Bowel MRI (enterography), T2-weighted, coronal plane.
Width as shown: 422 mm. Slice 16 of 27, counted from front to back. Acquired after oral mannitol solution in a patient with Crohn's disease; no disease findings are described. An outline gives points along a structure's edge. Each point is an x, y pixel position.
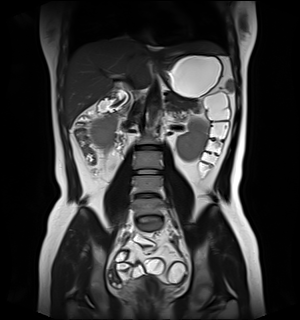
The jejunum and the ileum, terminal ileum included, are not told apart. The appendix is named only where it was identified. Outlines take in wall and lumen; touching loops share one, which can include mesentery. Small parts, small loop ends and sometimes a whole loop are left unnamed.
This slice shows the stomach on the patient's left, the duodenum on the patient's right, the small bowel, the ascending colon on the patient's right, the descending colon on the patient's left and the sigmoid colon.
The stomach is seen at outline 189,54 214,55 220,59 223,66 222,75 217,84 207,93 197,98 180,96 172,91 167,85 167,71 177,59.
The duodenum lies in 2 separate regions: outline 118,89 124,89 127,91 130,96 129,100 120,110 116,112 98,115 96,113 97,103 101,99 109,96; outline 118,130 122,131 126,135 125,145 121,150 118,150 115,145 115,133.
The small bowel lies in 2 separate regions: outline 120,249 128,249 130,251 128,259 132,262 136,260 142,262 143,269 146,273 137,278 130,278 125,281 122,280 117,275 113,262 115,254; outline 146,246 150,247 152,250 151,253 148,255 145,255 142,252 144,247.
The ascending colon lies at outline 89,110 92,110 94,112 86,131 91,147 96,154 98,170 95,173 92,172 90,168 89,170 87,163 84,159 73,135 73,129 76,119.
The descending colon lies at outline 217,91 225,92 229,98 231,110 229,120 230,125 217,161 207,174 202,178 197,164 208,138 208,130 210,126 210,122 205,116 205,109 202,100 206,95.
The sigmoid colon appears in 2 parts: outline 136,233 139,233 151,241 153,241 155,247 151,247 148,245 141,247 131,238; outline 155,257 159,257 165,261 167,270 174,261 181,261 186,264 187,275 183,281 177,284 169,283 166,278 166,269 161,275 152,275 148,273 145,270 144,260.